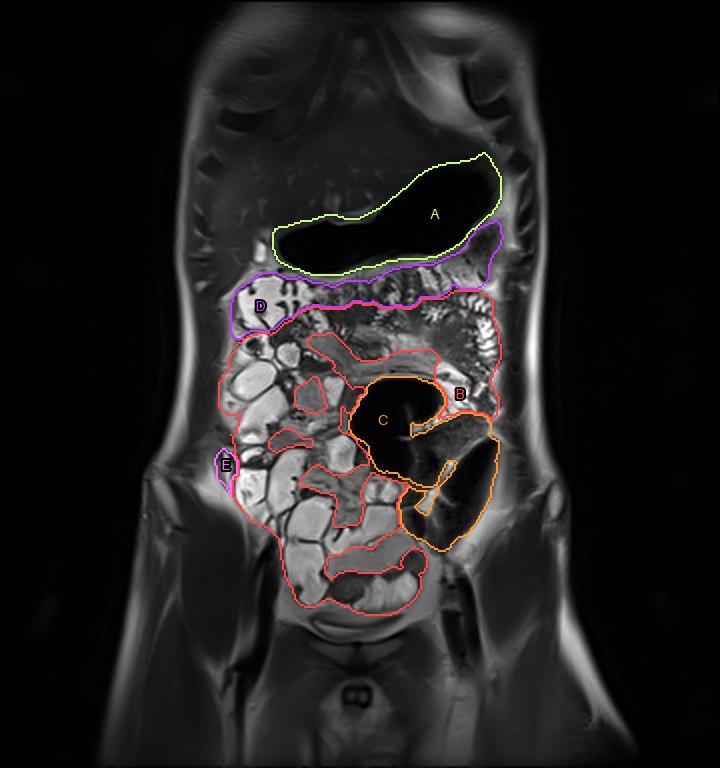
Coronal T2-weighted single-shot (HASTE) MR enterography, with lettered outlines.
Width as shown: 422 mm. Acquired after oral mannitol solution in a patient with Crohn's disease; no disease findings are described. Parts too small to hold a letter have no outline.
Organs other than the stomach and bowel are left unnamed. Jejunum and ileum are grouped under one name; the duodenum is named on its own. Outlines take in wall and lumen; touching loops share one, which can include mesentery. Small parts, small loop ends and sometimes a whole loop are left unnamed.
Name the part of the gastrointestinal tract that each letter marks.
A: stomach
B: small bowel
C: sigmoid colon
D: transverse colon
E: cecum